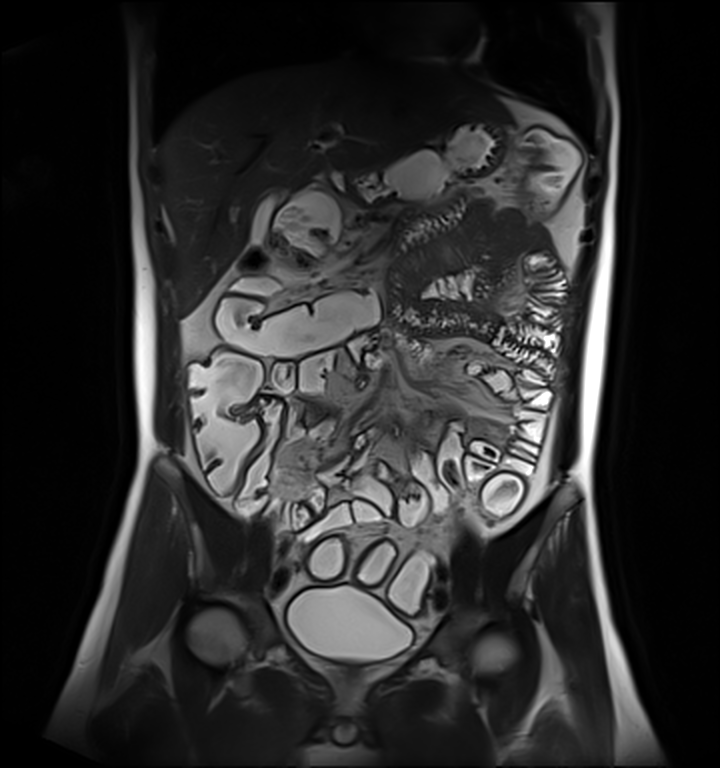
MR enterography, coronal T2-weighted HASTE.
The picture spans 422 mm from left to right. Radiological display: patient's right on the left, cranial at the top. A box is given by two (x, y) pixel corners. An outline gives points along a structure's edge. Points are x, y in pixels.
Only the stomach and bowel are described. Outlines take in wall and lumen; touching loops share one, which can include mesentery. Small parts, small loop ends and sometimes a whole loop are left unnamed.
Seen on this image: the stomach, the small intestine on both sides, the cecum on the right side, the ascending colon on the right side, the transverse colon on both sides, the descending colon on the left side and the sigmoid colon on both sides.
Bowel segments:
- Stomach: outline (470, 118) (497, 120) (509, 134) (505, 159) (493, 173) (458, 183) (439, 203) (429, 207) (392, 203) (377, 211) (364, 211) (348, 203) (348, 172) (375, 168) (414, 148) (437, 146) (456, 124)
- Small intestine: outline (460, 190) (491, 198) (498, 212) (511, 208) (530, 222) (541, 222) (549, 230) (567, 272) (569, 297) (563, 310) (559, 371) (553, 384) (555, 399) (537, 469) (529, 477) (511, 469) (498, 469) (479, 485) (464, 489) (443, 517) (428, 519) (413, 529) (386, 521) (330, 531) (314, 539) (296, 561) (290, 557) (290, 538) (280, 535) (269, 519) (240, 519) (230, 507) (230, 496) (238, 491) (244, 468) (264, 445) (264, 428) (258, 416) (253, 409) (246, 413) (244, 408) (262, 391) (268, 362) (301, 360) (341, 346) (382, 323) (384, 274) (390, 258) (380, 249) (380, 242) (386, 237) (392, 218) (402, 208) (433, 208), minus the area inside outline (516, 286) (523, 288) (525, 296) (521, 307) (502, 311) (502, 298), outline (444, 338) (473, 338) (511, 366) (490, 365) (477, 359) (465, 364) (465, 373) (505, 406) (507, 421) (468, 417) (452, 409) (441, 422) (435, 443) (417, 433) (411, 436) (405, 452) (407, 475) (402, 475) (385, 459) (370, 457) (372, 446) (384, 434) (399, 440) (406, 433) (400, 418) (390, 415) (352, 433) (347, 451) (324, 461) (313, 472) (307, 491) (299, 499) (284, 499) (272, 493) (272, 470) (282, 444) (309, 440) (323, 448) (334, 441) (340, 416) (322, 401) (332, 374) (339, 374) (363, 392) (374, 376) (383, 374) (402, 356) (423, 358) (430, 351) (430, 340) and outline (334, 494) (345, 494) (345, 497) (338, 497) (337, 499) (332, 499) (332, 496)
- Cecum: outline (240, 410) (246, 414) (253, 410) (263, 428) (263, 439) (245, 464) (237, 491) (229, 497) (220, 497) (204, 481) (194, 457) (192, 434) (208, 426) (231, 422)
- Ascending colon: outline (218, 344) (261, 360) (265, 383) (257, 397) (234, 413) (231, 421) (190, 433) (184, 366)
- Transverse colon: outline (312, 182) (325, 182) (343, 198) (345, 231) (339, 243) (317, 264) (317, 273) (300, 279) (277, 303) (271, 304) (271, 309) (309, 304) (318, 298) (349, 298) (358, 288) (379, 286) (383, 290) (383, 319) (371, 331) (301, 359) (262, 361) (224, 345) (216, 337) (210, 323) (212, 308) (236, 275) (242, 254) (252, 246) (268, 247) (266, 230) (274, 206) (298, 186); outline (532, 124) (547, 126) (567, 137) (563, 138) (561, 145) (524, 169) (514, 144) (520, 132)
- Descending colon: box (478, 470)-(529, 525); outline (564, 138) (571, 138) (581, 148) (583, 167) (561, 209) (553, 217) (540, 221) (534, 219) (528, 206) (524, 205) (520, 197) (520, 182) (524, 170) (561, 146)
- Sigmoid colon: box (302, 534)-(351, 583); box (352, 536)-(439, 619)